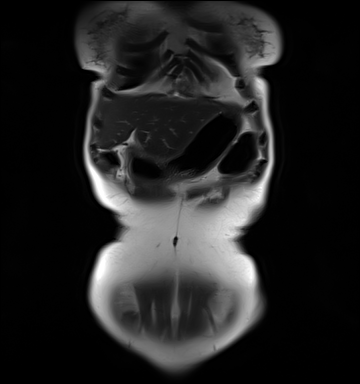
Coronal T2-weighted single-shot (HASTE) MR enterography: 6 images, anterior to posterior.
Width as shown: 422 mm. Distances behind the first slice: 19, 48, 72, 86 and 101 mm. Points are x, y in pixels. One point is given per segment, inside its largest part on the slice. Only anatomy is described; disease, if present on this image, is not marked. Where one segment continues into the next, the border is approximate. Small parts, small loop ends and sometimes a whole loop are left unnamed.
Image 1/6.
Stomach (210, 145), transverse colon (240, 155).
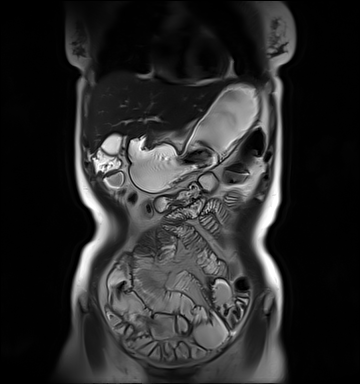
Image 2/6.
Stomach (154, 169), jejunum/ileum (112, 281), transverse colon (207, 183), descending colon (241, 284), sigmoid colon (233, 309).
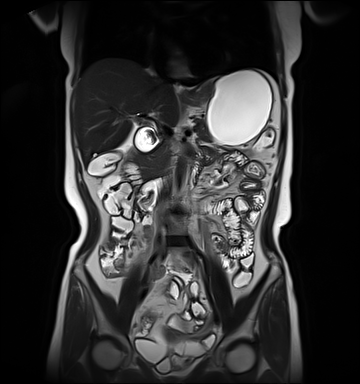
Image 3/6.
Stomach (238, 110), duodenum (146, 191), jejunum/ileum (254, 215), appendix (162, 268), cecum (111, 254), ascending colon (102, 165), transverse colon (118, 197), descending colon (245, 275), sigmoid colon (200, 316).
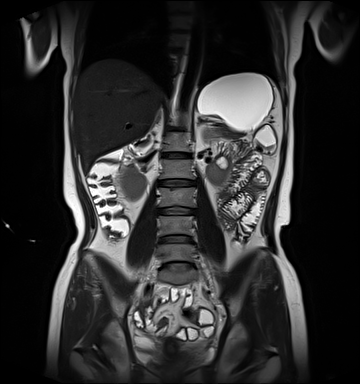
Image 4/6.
Stomach (242, 100), duodenum (143, 146), jejunum/ileum (257, 208), cecum (113, 238), ascending colon (112, 218), descending colon (265, 138), sigmoid colon (202, 317), rectum (172, 374).
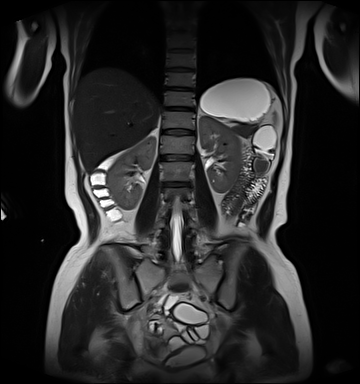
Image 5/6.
Stomach (245, 99), jejunum/ileum (171, 301), ascending colon (97, 180), descending colon (264, 141), sigmoid colon (185, 312), rectum (183, 357).
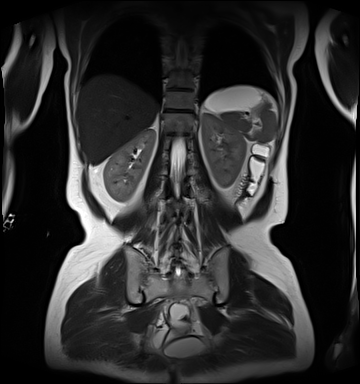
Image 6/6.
Stomach (242, 98), jejunum/ileum (159, 329), descending colon (257, 162), sigmoid colon (176, 308), rectum (178, 345).
Summary: stomach (images 1, 2, 3, 4, 5 and 6); duodenum (images 3 and 4); jejunum/ileum (images 2, 3, 4, 5 and 6); appendix (image 3); cecum (images 3 and 4); ascending colon (images 3, 4 and 5); transverse colon (images 1, 2 and 3); descending colon (images 2, 3, 4, 5 and 6); sigmoid colon (images 2, 3, 4, 5 and 6); rectum (images 4, 5 and 6).